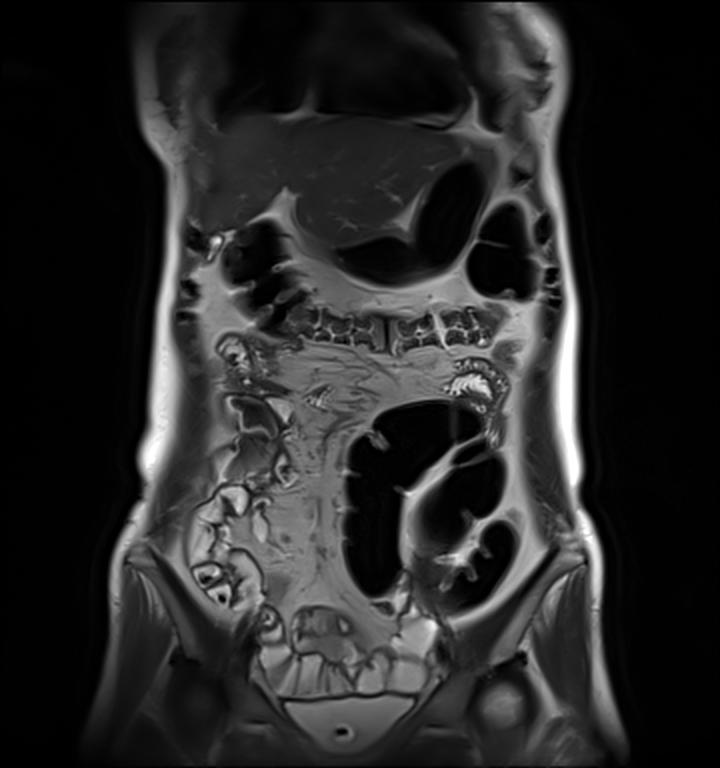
Coronal T2-weighted MRI of the abdomen and pelvis (MR enterography).
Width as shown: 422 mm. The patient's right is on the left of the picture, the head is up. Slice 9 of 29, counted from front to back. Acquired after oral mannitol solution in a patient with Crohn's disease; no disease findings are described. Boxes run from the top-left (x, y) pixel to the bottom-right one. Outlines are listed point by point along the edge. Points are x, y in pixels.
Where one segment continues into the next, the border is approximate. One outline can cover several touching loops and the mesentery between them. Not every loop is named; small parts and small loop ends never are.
This slice shows the stomach, the small intestine (jejunum and ileum) on both sides, the transverse colon on both sides and the sigmoid colon.
The stomach is seen at outline 460,158 493,162 489,174 491,193 473,226 471,239 447,273 409,287 386,289 354,279 330,259 334,248 355,244 380,232 393,232 411,240 412,218 420,198 438,172.
Small intestine (jejunum and ileum), 2 separate parts: outline 258,328 268,340 315,340 308,341 301,351 278,353 277,369 271,376 276,384 291,392 297,435 287,444 287,451 299,472 299,483 273,492 273,503 265,514 271,530 267,541 254,539 250,518 244,515 229,522 231,543 251,552 266,582 274,572 289,580 291,587 277,606 286,628 302,606 325,604 353,622 353,639 366,652 385,646 398,627 395,619 376,613 374,602 387,596 404,572 413,576 415,593 443,624 429,656 429,679 417,693 346,693 319,699 276,695 256,663 252,618 212,603 194,583 184,563 182,540 208,477 208,460 216,448 231,442 236,435 224,423 220,411 220,396 228,388 224,383 226,366 216,353 216,342 226,332 249,334, minus the area inside outline 328,636 335,636 339,640 333,657 328,657 320,651 320,642; outline 500,340 517,340 519,351 515,354 515,367 509,372 511,387 503,404 507,418 505,439 499,447 490,447 478,433 480,422 476,414 448,399 440,386 456,373 456,360 466,356 489,358 492,346.
The transverse colon appears in 2 parts: outline 258,220 275,220 293,238 291,265 297,270 301,287 307,290 303,300 306,306 323,308 338,318 383,310 403,314 410,320 424,314 437,320 444,310 491,302 507,310 509,321 491,345 481,349 471,343 420,343 401,353 376,353 365,345 320,343 311,337 270,337 262,333 257,319 238,311 234,290 220,273 220,256 226,244 240,228; box (464, 200) to (539, 303).
The sigmoid colon lies in 2 separate regions: outline 428,400 453,400 469,408 479,422 479,431 454,445 405,494 399,528 403,573 387,595 366,597 352,581 342,555 342,522 348,509 344,493 348,448 358,436 372,431 374,420 382,412; box (412, 444) to (523, 615).